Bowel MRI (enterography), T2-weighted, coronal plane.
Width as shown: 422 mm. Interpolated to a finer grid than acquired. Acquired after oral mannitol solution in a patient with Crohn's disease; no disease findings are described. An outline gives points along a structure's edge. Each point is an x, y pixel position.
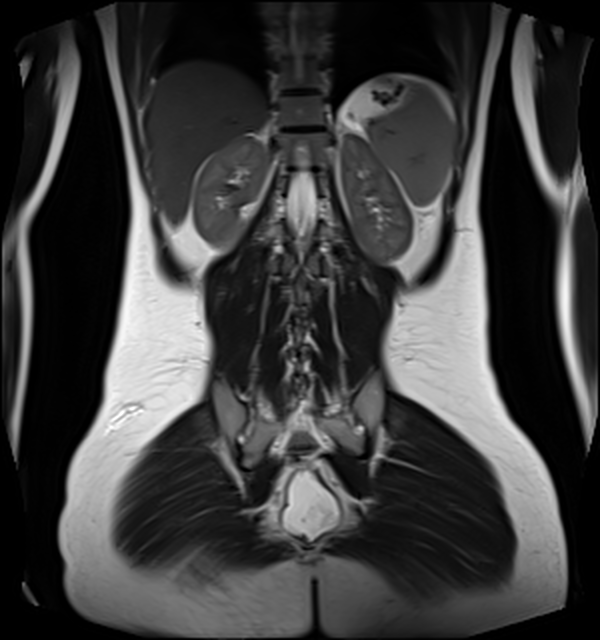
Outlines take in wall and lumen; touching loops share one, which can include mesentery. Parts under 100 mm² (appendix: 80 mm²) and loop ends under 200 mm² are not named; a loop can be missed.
Seen on this image: the stomach on the patient's left and the rectum.
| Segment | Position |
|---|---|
| stomach | outline 388,74 403,74 409,78 409,91 403,105 387,115 368,119 361,129 346,127 338,117 338,110 350,92 366,80 |
| rectum | outline 306,466 319,470 325,483 339,496 343,508 337,529 315,543 304,543 292,537 278,523 278,512 284,503 284,484 296,468 |